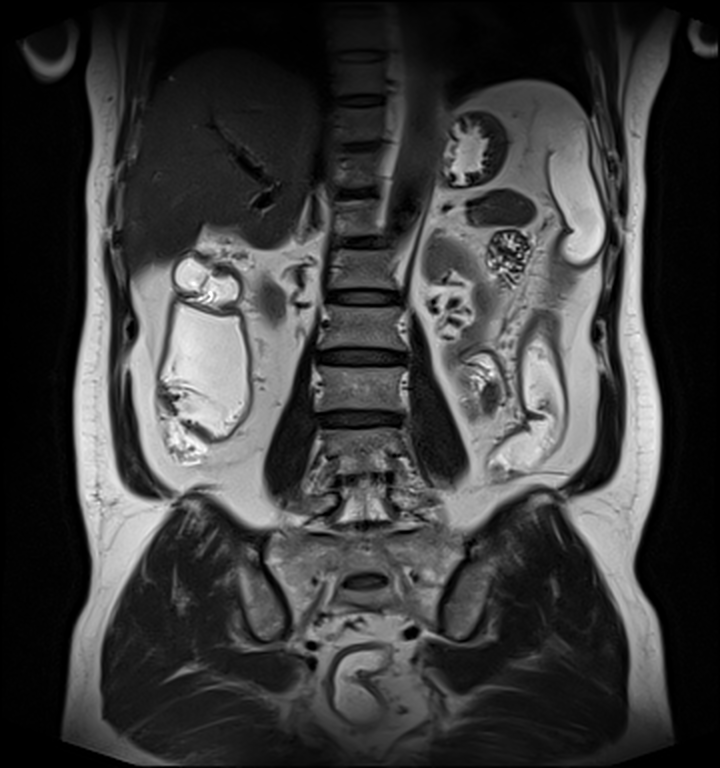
Magnetic resonance enterography at 3 T, coronal T2 HASTE.
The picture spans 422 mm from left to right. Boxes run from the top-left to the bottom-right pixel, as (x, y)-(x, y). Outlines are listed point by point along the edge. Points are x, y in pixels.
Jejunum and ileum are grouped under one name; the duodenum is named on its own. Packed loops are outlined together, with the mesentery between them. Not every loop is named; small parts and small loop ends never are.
Stomach: box (440, 110)-(511, 187).
The small bowel lies in 2 separate regions: box (464, 350)-(507, 419); box (484, 230)-(533, 289).
The ascending colon occupies box (154, 238)-(253, 465).
Descending colon: outline (572, 130) (581, 130) (591, 144) (591, 161) (607, 212) (607, 241) (597, 261) (578, 273) (551, 306) (559, 318) (559, 353) (569, 404) (565, 437) (529, 473) (498, 481) (486, 469) (486, 454) (498, 438) (522, 421) (516, 391) (516, 348) (532, 312) (548, 305) (548, 262) (562, 229) (546, 187) (544, 158) (548, 148).
The rectum lies at box (326, 644)-(391, 729).